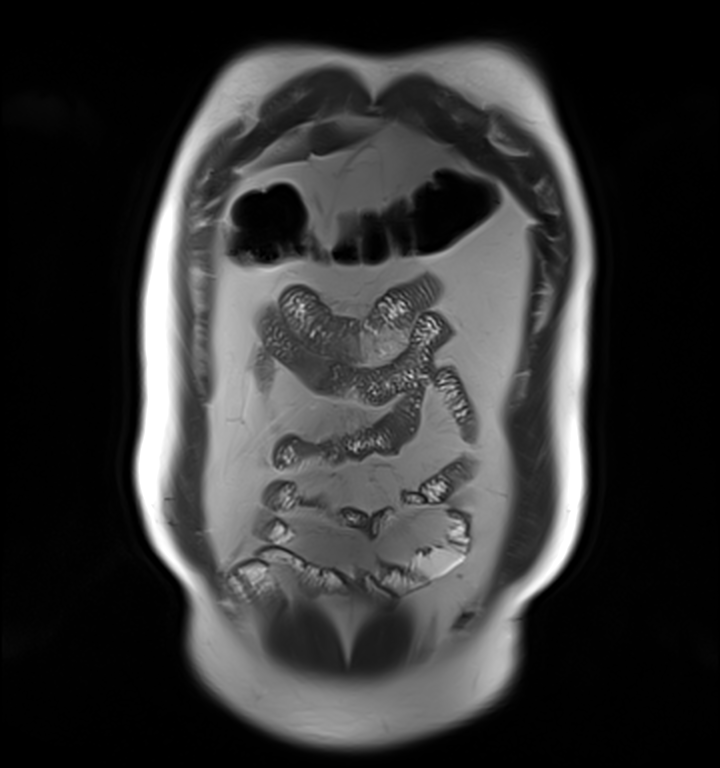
Bowel MRI (enterography), T2-weighted, coronal plane.
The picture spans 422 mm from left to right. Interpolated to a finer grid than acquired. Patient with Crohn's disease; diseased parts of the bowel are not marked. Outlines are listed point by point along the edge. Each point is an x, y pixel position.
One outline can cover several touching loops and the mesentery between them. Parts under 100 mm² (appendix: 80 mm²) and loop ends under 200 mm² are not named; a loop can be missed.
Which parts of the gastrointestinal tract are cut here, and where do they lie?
The small intestine lies in 2 separate regions: outline 460,456 467,456 475,466 473,477 455,494 455,505 469,514 471,545 465,559 445,575 417,589 402,591 399,597 367,591 310,593 304,591 300,582 291,575 282,577 273,591 261,597 238,597 230,589 228,574 232,568 253,558 268,545 265,539 254,535 254,522 256,512 264,503 262,492 272,480 293,480 301,497 308,500 321,494 330,510 355,506 373,512 382,506 393,506 401,520 401,527 393,537 372,539 355,529 336,527 330,516 320,511 317,505 296,505 285,511 274,511 273,515 281,518 297,534 293,547 304,560 340,570 375,568 384,560 398,566 409,566 418,550 436,544 446,545 440,525 446,506 443,503 421,507 404,505 398,494 417,488 422,478 431,476; outline 424,274 435,276 441,284 441,293 431,309 455,330 453,339 437,352 435,361 451,364 457,370 475,410 477,441 473,445 464,441 440,390 430,385 423,394 419,429 399,455 372,455 365,461 306,461 299,469 276,469 272,465 272,450 282,436 295,434 317,444 332,436 349,434 371,426 394,407 396,400 368,405 355,397 316,393 273,355 271,391 264,397 258,387 254,358 256,348 264,341 258,333 258,318 268,302 277,304 278,296 288,286 305,286 319,296 332,314 361,322 386,290, not counting the area inside outline 380,328 403,330 407,336 405,349 381,365 356,365 368,359 364,336.
Transverse colon: outline 436,168 455,168 485,178 501,196 501,205 485,223 445,251 411,257 392,255 379,265 360,263 335,269 316,267 305,257 288,257 277,265 258,265 236,263 228,255 226,242 234,229 232,206 250,190 263,192 274,184 291,184 303,200 309,227 326,248 333,248 342,214 366,208 383,212 394,198 409,200.